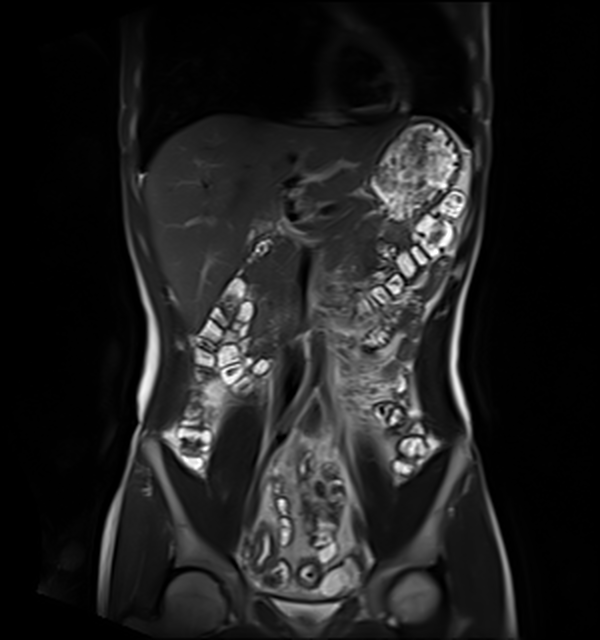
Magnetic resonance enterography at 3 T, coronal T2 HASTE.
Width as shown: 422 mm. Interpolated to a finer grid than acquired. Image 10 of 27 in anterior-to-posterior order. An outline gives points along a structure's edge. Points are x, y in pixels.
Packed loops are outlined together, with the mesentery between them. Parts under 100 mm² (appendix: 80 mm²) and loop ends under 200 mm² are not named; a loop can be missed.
Stomach and bowel:
- Stomach: outline 414,120 433,120 451,134 461,154 461,169 451,187 427,209 401,223 392,223 382,215 384,206 366,189 366,180 388,140 402,126
- Duodenum: outline 264,230 273,230 271,232 273,239 269,242 269,249 251,263 246,263 244,254 248,253 248,250 258,241 260,232; outline 286,310 295,312 297,323 287,335 276,335 275,343 272,343 266,322 272,316 279,318
- Jejunum/ileum: outline 214,380 221,380 225,384 225,395 219,402 221,413 217,416 221,427 217,431 212,431 204,423 204,392; outline 324,462 331,462 341,470 341,481 345,490 341,500 339,527 335,532 339,549 333,561 323,566 317,580 319,593 325,597 302,589 293,579 283,587 270,587 264,583 262,574 256,567 256,536 262,528 271,530 274,536 278,531 274,484 281,484 281,495 289,502 289,517 293,522 291,543 278,547 275,557 285,558 295,572 302,560 314,555 314,550 308,543 306,524 300,519 298,500 305,498 311,502 314,514 326,507 326,502 314,489 314,484 324,477; outline 304,452 309,452 311,455 307,458 309,475 302,479 298,475 298,460; outline 364,228 377,228 382,232 389,230 402,236 411,234 411,243 406,241 377,283 369,291 356,297 358,292 363,292 368,287 368,278 363,269 358,269 351,275 344,273 342,264 350,257 346,251 348,244 357,240 360,230; outline 442,252 447,254 447,267 437,291 427,302 411,356 411,407 407,431 401,437 390,439 384,435 384,426 375,417 360,411 362,404 392,397 384,385 386,360 366,353 360,347 360,340 382,317 380,312 397,300 408,286 423,278
- Ascending colon: outline 232,276 247,278 249,299 239,302 235,319 215,346 217,377 209,385 203,386 203,423 209,428 211,447 207,461 201,467 190,469 174,453 178,418 186,407 192,387 190,344 194,337 194,328 198,327 206,308 224,293
- Transverse colon: outline 250,296 255,304 251,343 260,356 273,358 273,367 271,373 251,393 238,395 232,393 218,379 216,348 220,338 236,319 240,302 247,302; outline 452,188 465,192 467,205 455,222 455,239 449,249 438,253 425,275 408,285 377,315 367,321 354,319 352,310 356,298 378,283 400,248 412,243 414,222 420,214
- Sigmoid colon: outline 352,552 365,554 365,571 361,585 341,597 322,595 318,581 320,574; outline 416,418 423,422 427,430 427,453 417,462 411,475 402,477 392,471 396,442 408,431 408,426